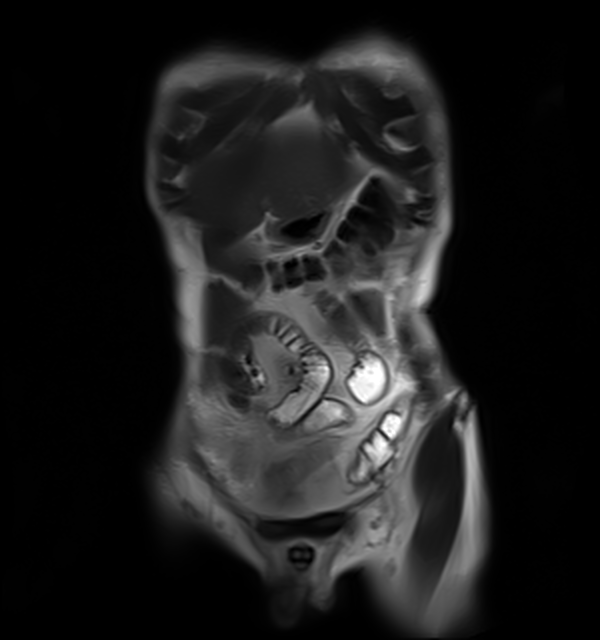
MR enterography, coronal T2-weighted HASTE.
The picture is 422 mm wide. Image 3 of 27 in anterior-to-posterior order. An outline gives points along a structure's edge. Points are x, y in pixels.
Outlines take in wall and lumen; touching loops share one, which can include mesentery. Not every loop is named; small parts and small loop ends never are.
The stomach is seen at outline 318,212 327,212 329,219 323,233 309,243 292,245 266,235 268,224 289,222 294,218 311,216.
The small intestine (jejunum and ileum) lies in 3 separate regions: outline 244,340 251,344 253,357 263,368 267,383 257,395 249,398 251,407 247,411 238,411 230,405 228,394 234,389 232,382 238,369 238,352; outline 258,312 277,312 287,316 327,354 333,366 333,379 327,395 343,400 353,410 349,427 282,439 264,414 254,407 258,400 275,406 294,387 280,375 276,365 282,356 294,356 277,337 269,333 252,335 244,329 246,322; outline 322,290 343,304 357,333 367,342 369,349 379,354 387,364 387,393 373,405 362,405 354,401 346,389 344,380 354,363 354,354 332,322 318,309 316,294.
The transverse colon lies in 2 separate regions: outline 304,254 317,256 321,260 325,277 319,281 306,281 297,287 274,291 266,264 270,260 283,262 286,258; outline 370,176 385,178 393,190 397,210 395,233 391,243 384,245 367,261 352,251 353,269 345,275 338,275 332,260 324,257 322,250 336,237 338,224.
The sigmoid colon lies at outline 404,396 411,400 409,425 395,442 393,457 367,485 358,487 348,483 346,472 356,459 358,444 378,423 380,416.